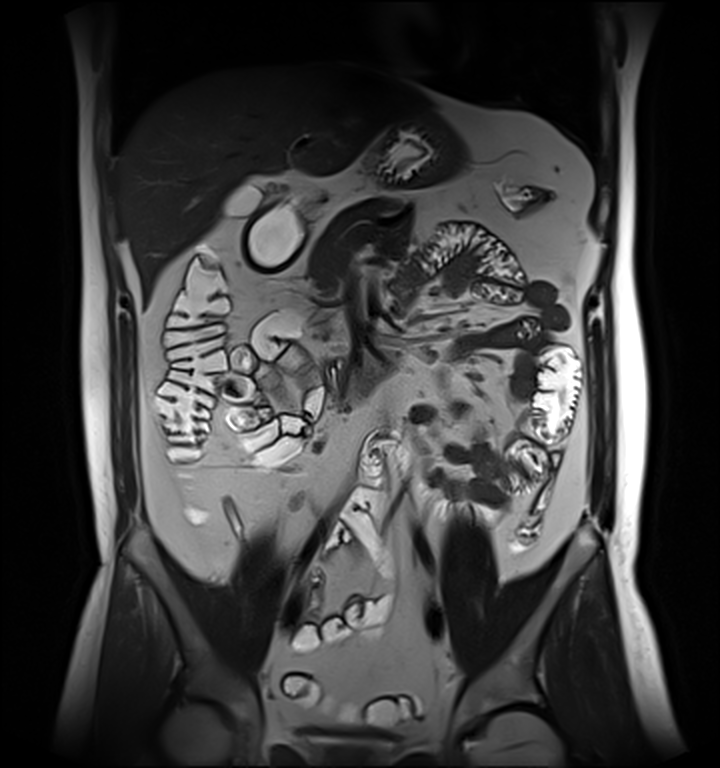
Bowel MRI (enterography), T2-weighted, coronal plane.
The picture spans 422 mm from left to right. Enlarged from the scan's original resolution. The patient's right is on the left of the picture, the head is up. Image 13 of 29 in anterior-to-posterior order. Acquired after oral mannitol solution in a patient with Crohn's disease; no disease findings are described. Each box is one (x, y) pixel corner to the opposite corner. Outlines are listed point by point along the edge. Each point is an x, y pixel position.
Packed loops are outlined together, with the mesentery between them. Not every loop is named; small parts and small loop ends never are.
The stomach lies in 2 separate regions: box (240, 192) to (321, 273); box (364, 118) to (469, 189).
The duodenum lies in 2 separate regions: outline 386,350 397,352 393,371 370,385 369,389 360,391 354,370 366,356 379,358; outline 422,252 441,258 443,265 437,275 419,290 409,307 392,307 392,298 386,289 388,280.
The small intestine appears in 5 parts: outline 278,308 287,308 299,320 303,330 299,343 323,370 329,395 303,451 281,469 266,471 248,463 238,436 222,419 224,404 218,396 220,378 230,369 228,348 245,342 252,324, minus the area inside outline 284,376 291,376 303,390 301,409 297,413 276,411 272,403 272,400 281,402 286,397; outline 312,568 319,568 325,576 323,601 317,614 320,620 339,612 348,596 356,592 368,598 391,592 395,598 393,611 381,633 377,637 354,633 341,643 324,643 309,653 296,653 290,647 290,636 306,617 310,597 308,574; outline 374,430 397,434 411,458 411,465 405,473 389,478 385,497 375,512 375,525 383,549 393,566 391,577 382,577 370,558 355,547 338,547 331,553 322,551 340,508 356,485 356,464 362,440; box (408, 404) to (437, 425); outline 444,220 475,220 489,228 515,252 530,280 547,280 559,290 559,301 567,308 571,325 563,333 556,333 555,339 569,344 583,364 583,387 571,433 559,446 561,449 549,454 547,475 527,491 514,495 497,523 484,523 463,511 454,511 443,519 436,517 432,511 434,494 422,483 422,464 424,460 433,460 450,476 469,478 472,470 467,465 452,465 444,459 442,450 446,444 469,446 483,438 496,450 504,447 518,416 526,409 525,403 514,401 508,393 508,376 516,350 480,349 463,361 450,361 448,350 460,336 485,332 516,316 536,312 523,303 511,307 494,305 469,291 459,297 444,295 440,278 436,277 444,260 430,255 424,245.
The ascending colon is seen at box (152, 258) to (233, 465).
Transverse colon: outline 496,182 514,186 529,184 539,186 541,191 532,193 531,197 519,206 519,211 512,215 502,205 496,193.
The descending colon appears in 2 parts: outline 554,450 561,450 563,457 553,478 547,507 543,510 541,533 533,547 523,553 512,553 508,546 514,539 516,528 526,519 540,486 548,479 550,454; outline 542,188 553,190 555,201 531,215 519,219 514,217 520,206.
Sigmoid colon, 2 separate parts: box (280, 670) to (325, 709); box (334, 694) to (423, 729).